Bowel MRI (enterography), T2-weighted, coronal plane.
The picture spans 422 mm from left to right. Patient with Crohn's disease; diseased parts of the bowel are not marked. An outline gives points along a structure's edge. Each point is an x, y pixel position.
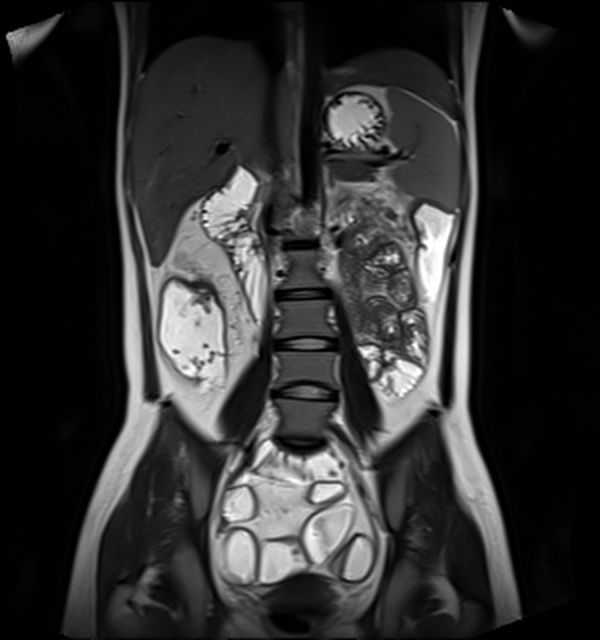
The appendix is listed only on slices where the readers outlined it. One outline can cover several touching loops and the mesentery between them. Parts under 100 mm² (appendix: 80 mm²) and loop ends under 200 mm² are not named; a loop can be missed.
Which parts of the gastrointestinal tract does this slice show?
The slice passes through the stomach, the duodenum on the right side, the small intestine on both sides, the ascending colon on the right side, the descending colon on the left side and the sigmoid colon on the left side.
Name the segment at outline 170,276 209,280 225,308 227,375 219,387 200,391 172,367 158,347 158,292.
Ascending colon.
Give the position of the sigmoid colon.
Outline 354,534 365,534 375,540 377,561 365,581 346,583 338,577 332,564 340,553 342,542 347,542.
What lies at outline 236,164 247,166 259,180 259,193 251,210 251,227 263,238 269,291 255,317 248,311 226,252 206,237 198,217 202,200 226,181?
Duodenum.
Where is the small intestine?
Outline 334,504 347,504 355,513 343,541 323,563 312,563 277,583 260,581 255,585 240,585 220,573 216,565 216,550 224,530 247,528 253,532 258,544 268,538 297,538 302,524 314,510; outline 264,440 271,440 280,450 296,456 331,450 343,462 343,483 347,493 331,503 310,505 304,499 305,485 256,475 249,484 257,498 255,517 233,523 226,521 220,511 222,494 238,476 252,469 256,452; outline 368,194 379,194 383,205 393,208 401,216 401,227 395,232 395,237 403,248 413,276 417,305 425,312 429,334 429,343 419,360 425,372 423,377 407,395 393,399 384,399 366,375 366,364 356,349 346,284 340,273 342,228 336,219 338,204 344,198.